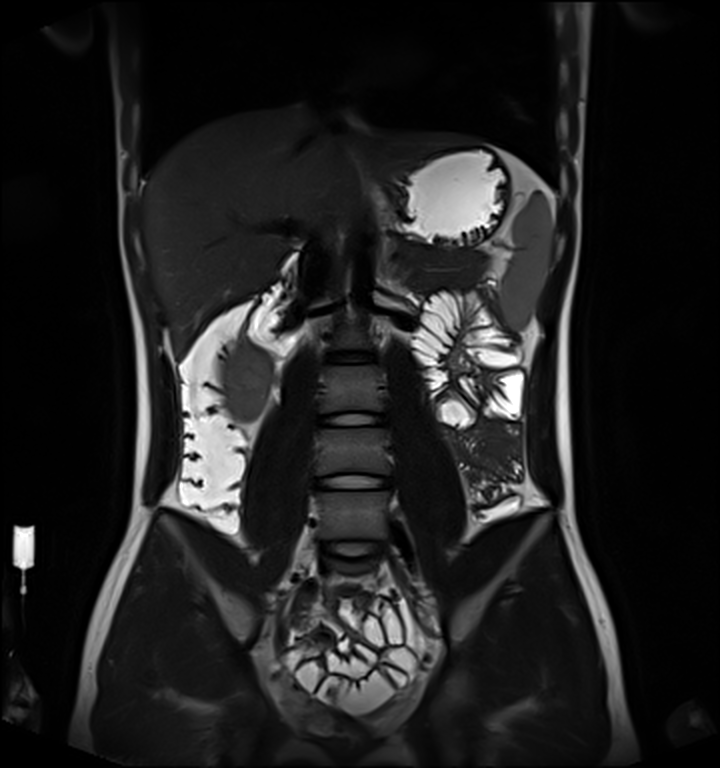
Coronal T2-weighted single-shot (HASTE) MR enterography.
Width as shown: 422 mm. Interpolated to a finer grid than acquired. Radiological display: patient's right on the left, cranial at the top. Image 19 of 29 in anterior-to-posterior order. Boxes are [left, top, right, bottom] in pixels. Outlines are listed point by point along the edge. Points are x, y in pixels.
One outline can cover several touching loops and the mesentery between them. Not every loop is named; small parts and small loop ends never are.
This slice shows the stomach to the left of the midline, the duodenum to the right of the midline, the small intestine (jejunum and ileum) on both sides of the midline, the cecum to the right of the midline, the ascending colon to the right of the midline, the descending colon to the left of the midline, the sigmoid colon and the rectum.
{"stomach": "box [394, 146, 511, 247]", "duodenum": "outline 292,248 303,252 303,263 293,301 279,324 279,333 297,334 299,339 289,355 280,359 246,339 244,320 258,294 278,275 282,256", "small intestine (jejunum and ileum)": "box [280, 578, 425, 715]; outline 442,288 462,294 468,288 489,292 495,317 521,348 521,367 527,376 521,420 525,479 515,491 493,503 470,505 468,486 458,469 448,430 434,417 434,406 410,351 410,336 420,317 418,298, not counting the area inside outline 456,348 457,353 455,354 455,359 453,361 455,362 456,366 461,366 463,368 463,373 454,373 451,369 448,369 450,367 450,358 452,357 452,354", "cecum": "box [190, 508, 241, 535]", "ascending colon": "box [176, 306, 249, 509]", "descending colon": "outline 486,278 493,278 495,280 495,287 497,288 497,307 501,312 501,317 518,334 521,334 521,339 514,337 508,331 508,328 496,317 494,308 490,303 492,301 492,294 489,291 482,291 479,287 476,287 478,284 483,284; outline 512,492 521,494 521,505 515,511 508,509 500,501", "sigmoid colon": "outline 344,584 361,586 363,591 359,595 340,595 336,591 335,609 332,611 324,605 322,598 324,594 331,594 338,586; box [472, 502, 511, 523]", "rectum": "box [302, 706, 369, 751]"}